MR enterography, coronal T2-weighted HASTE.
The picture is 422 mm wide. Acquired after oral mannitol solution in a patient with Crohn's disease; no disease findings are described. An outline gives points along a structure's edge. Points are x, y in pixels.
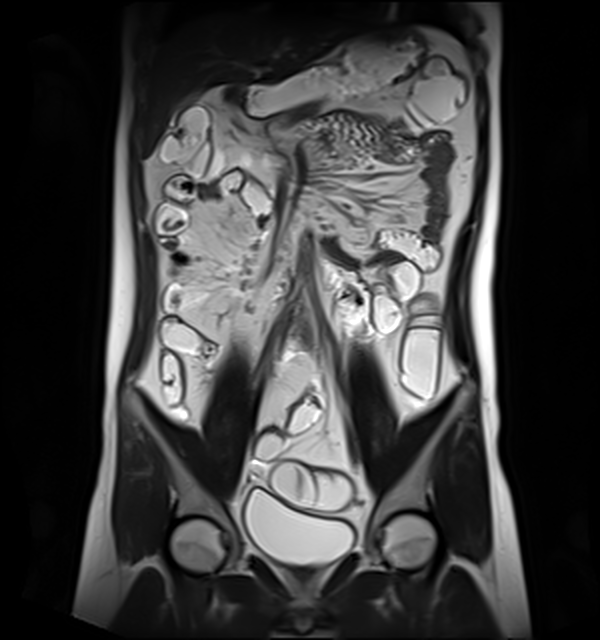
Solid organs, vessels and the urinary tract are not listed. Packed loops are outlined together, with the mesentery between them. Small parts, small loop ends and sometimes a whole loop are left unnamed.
The stomach occupies outline 390,26 411,28 427,42 427,59 411,77 380,87 369,95 350,97 345,101 322,97 267,119 252,119 238,107 246,84 275,82 310,64 327,62 348,42 377,34.
Jejunum/ileum, 4 separate parts: outline 230,168 245,170 267,188 273,198 273,209 269,217 260,225 233,193 224,195 219,201 196,199 189,206 189,225 183,232 181,248 193,261 187,267 180,267 179,273 170,277 168,272 172,269 172,260 158,243 158,236 152,225 154,208 162,201 160,190 164,180 172,174 185,174 194,182 205,184; outline 170,282 181,284 181,305 177,315 219,346 219,351 209,360 209,367 199,357 185,353 179,356 185,372 183,405 189,412 187,419 180,419 174,408 168,405 160,379 160,354 164,349 158,337 158,324 164,315 160,298; outline 312,380 319,384 319,393 323,396 321,417 303,433 292,437 289,447 279,457 267,463 250,465 248,460 252,457 252,448 258,434 268,426 283,428 288,417 288,408 308,390 314,391 314,386 310,383; outline 334,108 377,114 386,120 397,118 414,138 430,130 447,130 455,150 455,159 447,174 451,201 449,219 441,238 443,259 435,271 421,278 417,295 403,304 401,325 393,333 376,337 369,343 344,337 342,326 334,317 334,294 322,289 322,256 318,240 322,236 337,236 341,249 363,264 378,251 372,247 378,230 403,228 417,232 424,225 428,188 420,179 424,167 421,161 386,167 381,163 352,165 343,157 336,157 333,161 320,161 314,157 306,140 294,132 305,126 306,120.
The transverse colon appears in 2 parts: outline 192,104 201,104 209,110 213,147 225,156 225,169 215,179 192,179 177,167 158,159 162,138 174,127 176,116; outline 432,54 445,56 467,78 469,93 453,119 414,137 398,118 404,113 414,78.
The descending colon lies at outline 420,294 433,294 441,304 441,369 400,371 400,344 408,323 408,304.
The sigmoid colon lies in 2 separate regions: outline 282,458 295,458 310,466 345,472 355,484 355,499 339,513 320,513 290,505 266,483 268,470; outline 398,370 400,372 433,372 434,370 439,372 441,370 439,372 439,387 435,395 429,401 420,401 417,397 410,395 398,381.